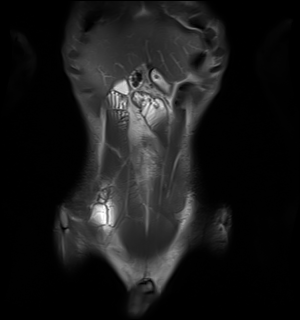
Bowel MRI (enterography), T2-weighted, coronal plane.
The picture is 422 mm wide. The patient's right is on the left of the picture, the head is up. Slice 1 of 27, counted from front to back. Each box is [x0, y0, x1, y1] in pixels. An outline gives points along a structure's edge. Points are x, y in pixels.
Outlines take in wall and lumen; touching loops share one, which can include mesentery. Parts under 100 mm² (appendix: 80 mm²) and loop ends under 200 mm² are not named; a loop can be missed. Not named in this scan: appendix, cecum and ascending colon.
{"stomach": "box [126, 65, 144, 91]; box [148, 67, 172, 94]", "jejunum/ileum": "outline 110,91 116,92 127,98 126,109 129,115 126,128 126,143 128,148 127,160 133,165 135,169 137,195 140,198 141,203 145,209 144,216 140,219 137,219 130,215 127,201 122,216 115,222 112,227 107,225 96,225 89,219 90,207 96,201 100,185 103,181 102,167 103,157 106,150 107,127 106,107 109,104 107,94", "transverse colon": "outline 121,79 125,79 126,85 132,92 137,92 139,90 144,91 154,97 162,99 167,109 167,122 155,130 150,129 140,114 139,109 133,104 130,95 131,93 126,95 114,89 116,83"}